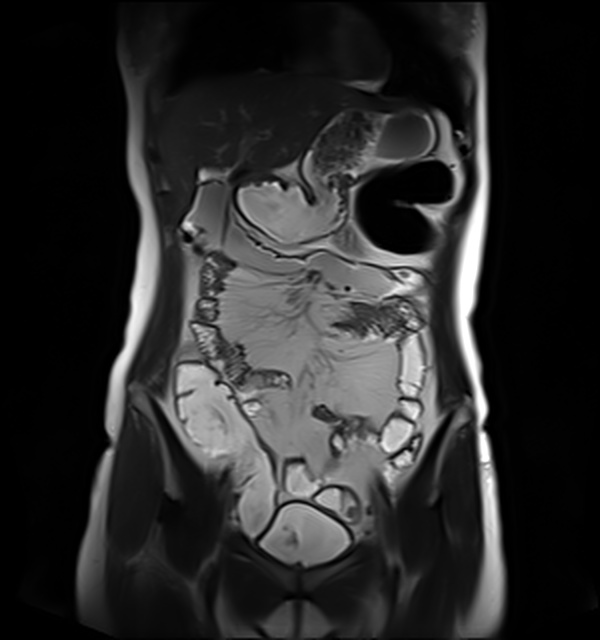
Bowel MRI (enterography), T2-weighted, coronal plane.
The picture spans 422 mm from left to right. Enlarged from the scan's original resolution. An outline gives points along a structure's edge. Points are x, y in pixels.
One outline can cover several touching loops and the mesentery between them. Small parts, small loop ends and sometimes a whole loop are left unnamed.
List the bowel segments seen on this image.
This slice shows the stomach, the small intestine on both sides, the cecum on the right side, the ascending colon on the right side, the transverse colon on both sides, the descending colon on the left side and the sigmoid colon.
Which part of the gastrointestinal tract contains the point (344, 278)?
Transverse colon.
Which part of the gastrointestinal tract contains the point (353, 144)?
Stomach.
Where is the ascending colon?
Outline 188,346 195,348 217,368 231,388 233,397 224,397 213,409 194,415 191,421 180,427 174,411 172,374 178,352; outline 208,180 223,182 229,217 213,251 206,249 203,255 196,255 182,237 180,220 190,207 194,190.
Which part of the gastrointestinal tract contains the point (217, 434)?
Cecum.
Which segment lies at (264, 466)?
Small intestine.